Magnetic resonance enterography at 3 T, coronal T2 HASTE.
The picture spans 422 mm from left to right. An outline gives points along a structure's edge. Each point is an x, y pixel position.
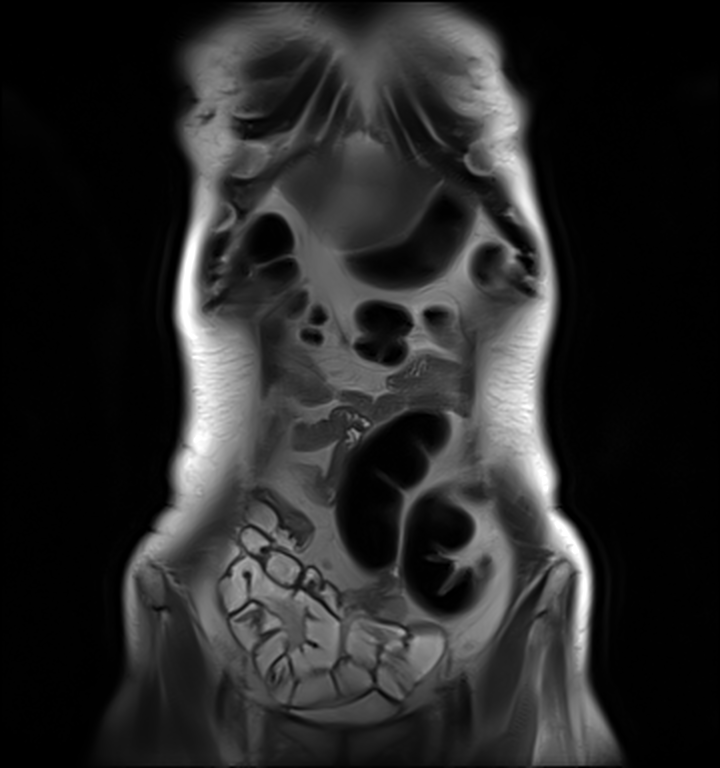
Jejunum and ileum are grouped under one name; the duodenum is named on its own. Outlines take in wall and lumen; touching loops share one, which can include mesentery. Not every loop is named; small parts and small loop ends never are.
Stomach: outline 442,188 457,192 475,214 473,227 447,271 413,289 382,289 362,281 350,269 348,260 405,240.
The jejunum/ileum lies in 3 separate regions: outline 254,488 271,490 282,504 311,520 311,541 297,554 302,564 315,566 336,588 375,580 378,572 385,570 395,582 393,591 407,606 403,621 410,626 433,624 445,632 447,649 443,659 403,699 370,691 357,699 296,709 272,697 254,669 252,656 230,635 226,618 216,603 224,548 242,521 248,494, excluding the area inside outline 288,604 293,606 298,612 301,612 301,641 299,643 290,641 288,630 278,611 282,606 287,606; outline 292,350 307,354 325,376 327,387 333,392 329,401 310,405 302,401 299,387 276,379 276,368; outline 426,354 457,366 459,375 455,381 463,382 463,391 450,389 447,393 459,396 465,402 465,411 457,407 429,411 398,409 378,419 345,458 335,501 329,505 316,503 302,485 300,468 315,466 325,474 328,458 336,444 328,443 307,451 296,449 290,439 292,426 296,422 315,424 327,418 340,403 338,394 342,392 355,390 372,398 385,394 388,376 401,372 416,358.
The transverse colon appears in 4 parts: outline 264,212 281,214 293,232 289,257 297,262 299,273 287,289 301,290 307,296 303,311 295,317 284,317 276,307 277,297 260,297 249,281 234,277 232,271 232,258 246,228; outline 366,300 389,300 409,310 413,327 405,338 407,357 403,363 386,367 356,353 354,342 362,334 354,312; outline 428,306 441,306 451,314 449,343 442,343 424,325 422,312; outline 490,240 505,248 505,261 501,271 487,285 478,285 470,275 470,256 478,244.
The sigmoid colon lies in 2 separate regions: outline 406,412 441,416 447,424 447,441 427,458 427,473 419,483 399,488 395,561 389,569 372,575 362,571 342,545 334,517 336,498 350,454 378,428; outline 442,486 449,501 463,508 475,524 467,545 441,554 453,566 451,577 466,568 475,570 484,556 491,558 491,575 477,601 455,617 436,617 424,611 410,597 400,573 408,514 422,494.